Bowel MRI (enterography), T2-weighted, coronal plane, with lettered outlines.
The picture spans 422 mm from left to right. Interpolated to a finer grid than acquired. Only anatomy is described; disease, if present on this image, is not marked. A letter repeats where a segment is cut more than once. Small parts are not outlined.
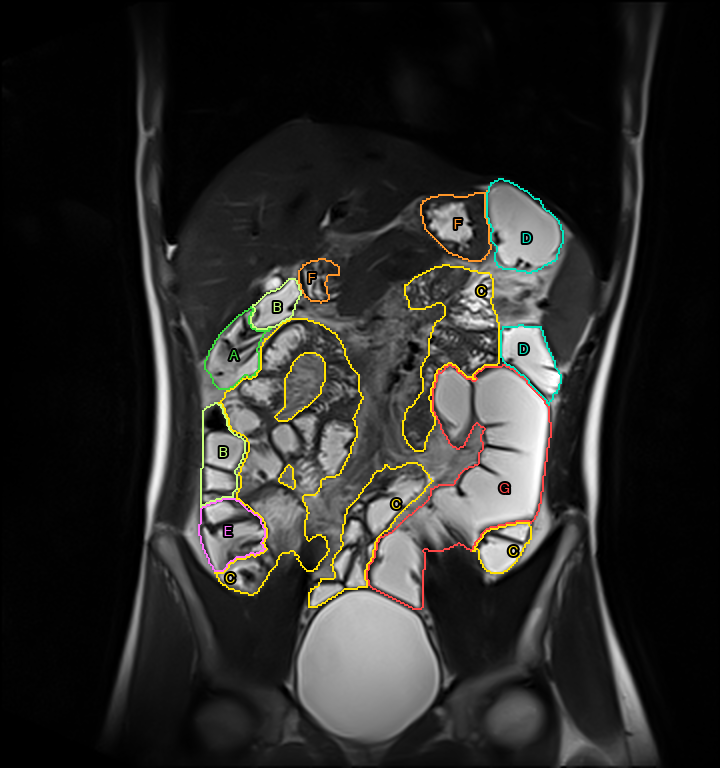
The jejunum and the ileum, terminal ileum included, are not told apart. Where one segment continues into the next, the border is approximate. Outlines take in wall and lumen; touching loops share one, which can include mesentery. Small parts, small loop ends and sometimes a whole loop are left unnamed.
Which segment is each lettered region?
A: transverse colon
B: ascending colon
C: small intestine
D: descending colon
E: cecum
F: stomach
G: sigmoid colon